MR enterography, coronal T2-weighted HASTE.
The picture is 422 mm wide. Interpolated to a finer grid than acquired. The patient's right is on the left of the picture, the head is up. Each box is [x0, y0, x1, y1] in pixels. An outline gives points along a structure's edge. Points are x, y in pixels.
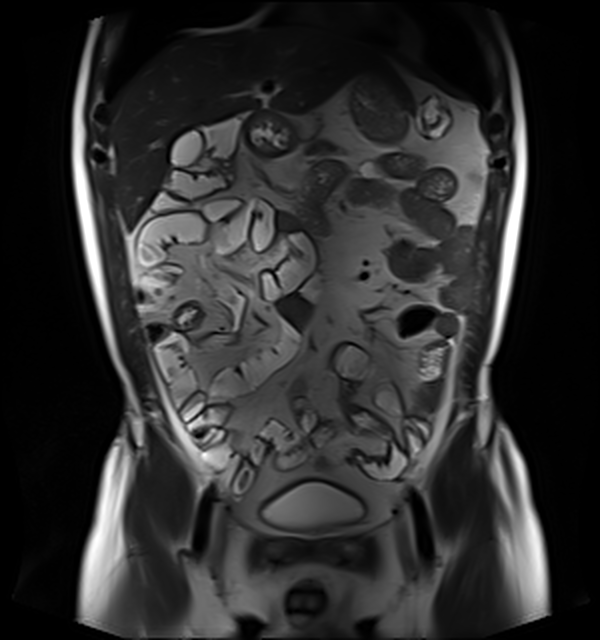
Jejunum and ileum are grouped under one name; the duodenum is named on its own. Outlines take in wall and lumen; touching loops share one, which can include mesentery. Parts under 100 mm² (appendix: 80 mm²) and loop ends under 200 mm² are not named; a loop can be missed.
This slice shows the stomach on both sides, the small intestine on both sides, the cecum on the right side, the ascending colon on the right side, the transverse colon on the left side and the sigmoid colon on the left side.
Stomach, 2 separate parts: box [242, 110, 299, 161]; box [350, 84, 411, 147].
Small intestine, 5 separate parts: outline 324,158 341,160 347,166 347,175 321,206 329,233 320,237 311,230 319,252 319,263 301,290 311,302 313,311 301,328 299,351 255,391 240,395 231,402 233,413 225,427 233,430 240,440 253,436 268,418 277,418 286,426 295,428 288,390 296,380 305,378 305,395 309,403 324,420 337,420 347,431 334,435 303,465 289,471 278,471 272,465 272,458 268,457 259,466 253,485 243,495 234,495 200,459 198,448 170,405 148,344 157,344 168,337 172,331 172,312 188,300 199,302 205,312 201,325 191,334 194,338 219,330 228,323 228,310 222,300 235,286 247,296 239,339 231,345 194,345 187,354 187,363 195,370 199,383 205,386 218,370 267,352 282,335 282,316 273,303 260,297 258,272 262,268 273,268 280,254 275,247 256,253 249,243 229,257 218,255 209,241 199,245 172,245 169,261 181,264 183,275 159,297 146,301 146,290 134,285 140,273 140,268 134,263 136,234 140,226 154,216 201,210 204,204 216,198 230,196 242,200 263,198 278,210 299,218 296,211 298,192 308,179 310,166; box [330, 342, 371, 383]; outline 384,152 423,156 426,168 441,166 455,174 457,191 443,202 443,207 455,216 458,226 475,228 465,313 456,313 451,307 438,303 438,290 454,279 451,273 436,269 423,283 408,283 392,275 388,269 384,250 394,240 407,238 418,246 436,243 404,215 397,199 385,205 358,205 348,199 352,180 385,182 396,192 412,185 411,181 394,179 389,173 380,175 376,171 374,160; box [372, 382, 407, 417]; outline 438,314 453,314 459,318 457,337 451,344 441,399 433,416 431,439 421,442 421,453 415,461 410,461 400,424 406,416 414,415 414,408 418,405 422,385 418,375 420,350 430,340 442,339 432,329 432,322.
The cecum occupies box [146, 322, 171, 343].
Ascending colon: outline 230,118 241,122 241,133 231,154 235,183 205,199 194,201 185,211 152,215 148,211 148,202 170,181 174,168 187,168 201,174 209,172 218,163 206,151 206,136 202,130 210,124 223,124.
Transverse colon: box [416, 94, 453, 141].
The sigmoid colon lies in 2 separate regions: outline 342,378 359,382 351,401 361,404 378,416 381,414 395,430 395,439 399,445 405,448 409,467 399,481 374,481 346,461 352,448 381,456 386,449 386,442 371,433 354,433 346,425 346,418 338,407 338,386; box [398, 304, 443, 337].